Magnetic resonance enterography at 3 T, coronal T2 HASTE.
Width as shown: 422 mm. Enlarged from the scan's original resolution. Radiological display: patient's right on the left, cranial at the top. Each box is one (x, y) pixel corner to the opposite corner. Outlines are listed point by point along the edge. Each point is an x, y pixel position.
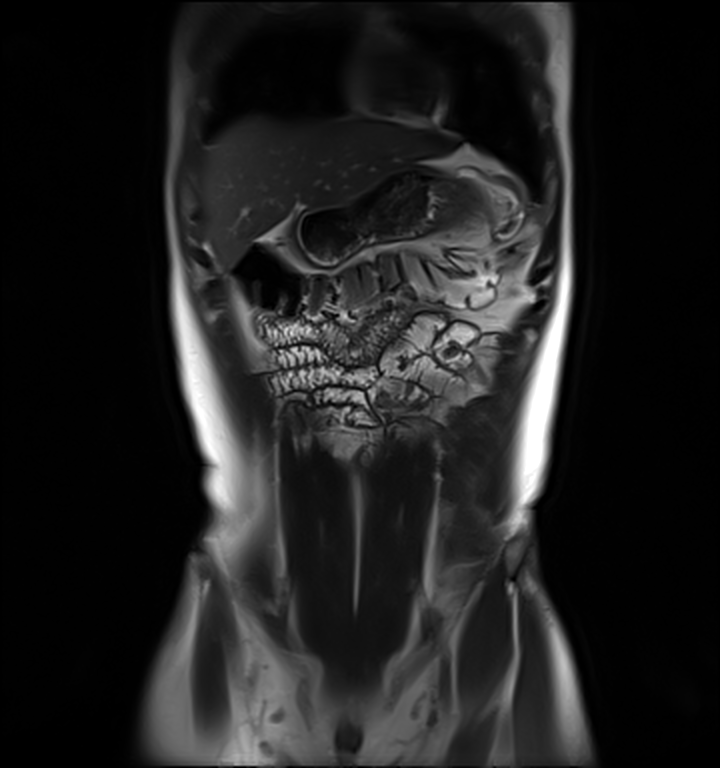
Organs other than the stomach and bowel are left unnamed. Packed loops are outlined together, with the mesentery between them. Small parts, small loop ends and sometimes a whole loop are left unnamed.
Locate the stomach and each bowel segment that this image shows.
The stomach is seen at outline 408,164 414,168 422,164 439,166 452,180 469,178 485,202 485,217 479,229 443,239 370,247 331,269 318,269 294,251 290,226 302,210 322,202 337,202, minus the area inside outline 364,208 365,208 365,211 363,212 363,215 360,215 359,217 354,217 352,215 354,212 359,212 360,210 363,210.
Small intestine: box (254, 300) to (501, 449).
Transverse colon, 2 separate parts: box (232, 240) to (499, 319); outline 456,166 479,166 488,174 503,174 517,184 525,206 525,221 513,239 507,243 490,239 488,206 472,176 456,175.
The descending colon lies at outline 526,220 533,222 533,249 523,262 521,275 504,279 496,252 516,237.